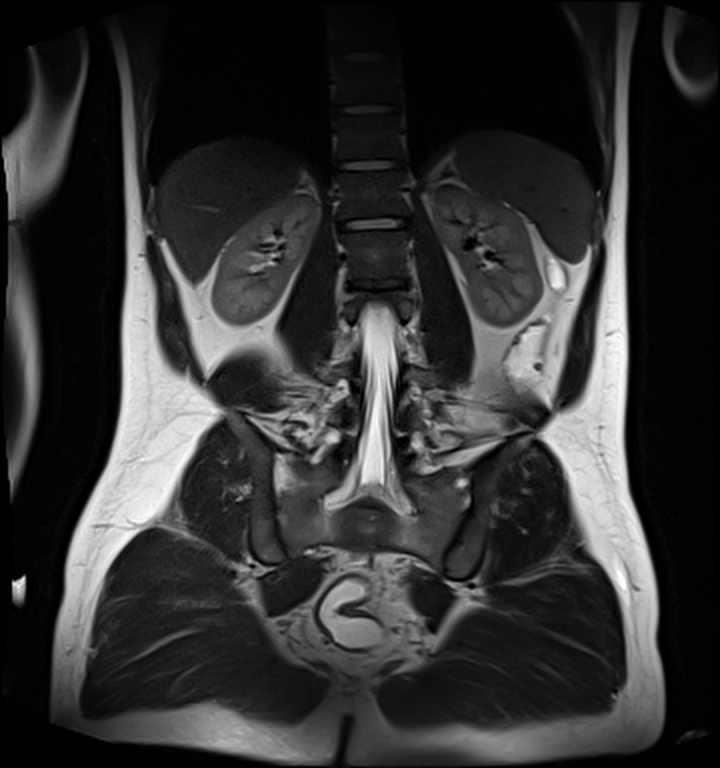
Magnetic resonance enterography at 3 T, coronal T2 HASTE.
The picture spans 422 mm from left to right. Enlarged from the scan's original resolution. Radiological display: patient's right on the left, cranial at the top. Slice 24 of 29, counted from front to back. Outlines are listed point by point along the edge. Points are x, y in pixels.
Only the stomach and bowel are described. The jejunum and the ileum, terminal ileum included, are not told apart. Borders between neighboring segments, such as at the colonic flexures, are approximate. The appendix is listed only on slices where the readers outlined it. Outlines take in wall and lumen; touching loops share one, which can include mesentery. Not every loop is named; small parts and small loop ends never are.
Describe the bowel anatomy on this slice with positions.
The slice passes through the descending colon on the left side and the rectum.
The descending colon appears in 2 parts: outline 542,312 553,314 543,373 529,387 516,389 502,369 504,350 512,338; outline 546,254 555,256 567,268 569,285 563,293 554,293 546,283.
Rectum: outline 348,572 369,580 371,593 361,609 375,616 385,628 383,641 367,653 350,653 336,647 316,627 312,615 326,586.